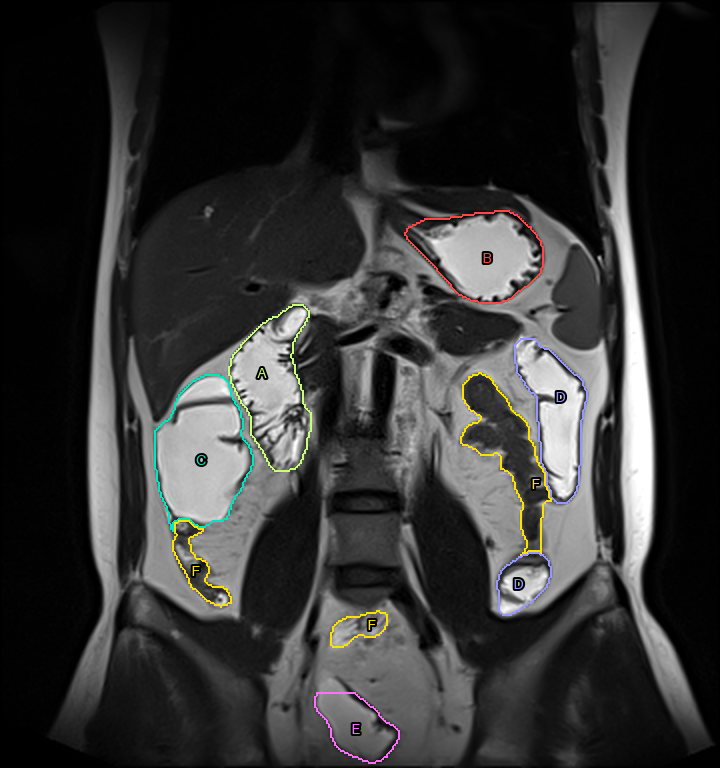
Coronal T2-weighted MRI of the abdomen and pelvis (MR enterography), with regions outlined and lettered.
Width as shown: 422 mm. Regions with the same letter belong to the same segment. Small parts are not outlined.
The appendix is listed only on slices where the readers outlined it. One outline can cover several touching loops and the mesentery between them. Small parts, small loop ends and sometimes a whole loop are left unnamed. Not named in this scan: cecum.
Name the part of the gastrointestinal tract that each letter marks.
A: duodenum
B: stomach
C: ascending colon
D: descending colon
E: rectum
F: small bowel